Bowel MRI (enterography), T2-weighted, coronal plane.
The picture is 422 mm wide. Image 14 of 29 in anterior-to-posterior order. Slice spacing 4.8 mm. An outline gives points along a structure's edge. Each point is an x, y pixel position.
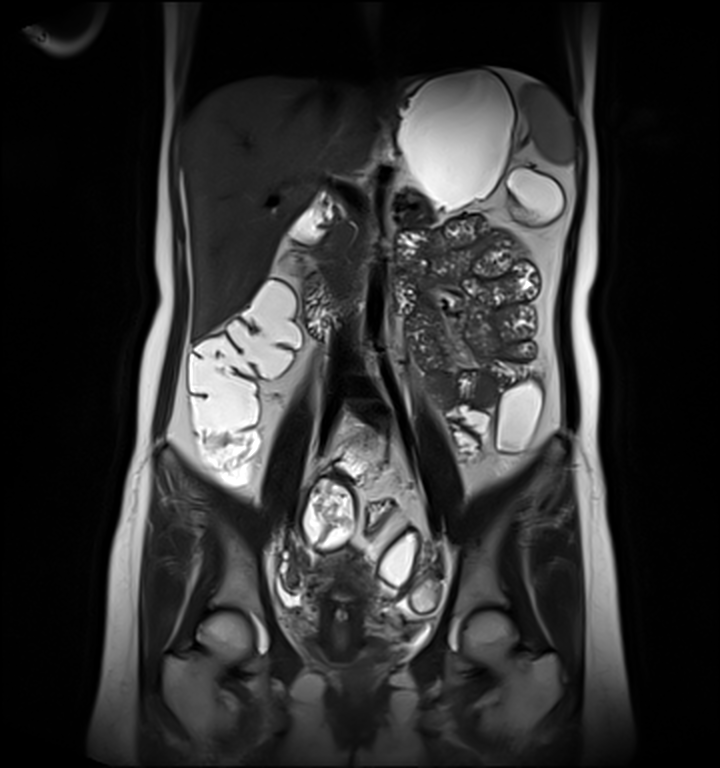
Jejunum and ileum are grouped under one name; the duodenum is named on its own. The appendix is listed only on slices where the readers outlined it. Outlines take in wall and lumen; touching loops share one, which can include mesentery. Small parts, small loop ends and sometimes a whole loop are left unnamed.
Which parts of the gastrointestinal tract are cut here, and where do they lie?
The stomach appears in 2 parts: outline 292,250 299,254 299,275 286,275 278,269 278,260; outline 468,66 491,68 507,82 513,94 517,123 511,155 505,175 487,199 451,213 438,213 406,183 400,171 392,143 396,106 422,80.
The duodenum lies in 2 separate regions: outline 320,190 331,196 335,213 327,224 323,239 311,246 311,257 317,262 332,296 342,302 356,298 365,302 359,313 344,313 339,327 325,341 310,337 302,325 300,300 304,264 294,244 284,237 290,222; outline 402,226 423,228 425,245 415,266 417,307 407,317 398,319 390,313 394,263 392,234.
The small intestine appears in 2 parts: outline 326,472 347,478 359,509 349,541 333,551 318,551 302,541 300,512 312,482; outline 462,212 481,212 494,226 511,230 523,242 541,274 541,291 533,302 537,310 537,357 531,369 522,371 499,394 481,455 469,463 458,459 448,424 414,359 402,323 418,307 416,266 426,245 426,228.
The cecum occupies outline 248,460 251,464 249,481 237,487 226,485 220,470 235,472.
The ascending colon lies at outline 270,276 287,282 297,296 303,345 281,377 259,382 259,451 235,471 216,469 204,461 192,431 186,354 196,342 219,330 245,308.
The transverse colon occupies outline 514,166 533,166 540,172 551,174 561,184 548,187 523,202 527,225 514,221 508,211 504,178.
Descending colon, 2 separate parts: outline 526,370 539,372 547,382 543,411 540,409 537,414 539,423 527,449 510,447 496,451 492,445 496,402; outline 560,186 565,192 565,209 561,217 545,227 530,227 526,223 524,202 548,188.
The sigmoid colon lies in 3 separate regions: outline 352,438 361,444 363,455 369,460 369,471 350,483 347,477 326,467 326,458 338,444; outline 370,498 395,500 419,526 421,549 415,573 403,589 384,585 376,577 376,566 368,559 362,530; outline 510,448 519,448 523,459 503,475 498,475 494,471 494,458 500,450.